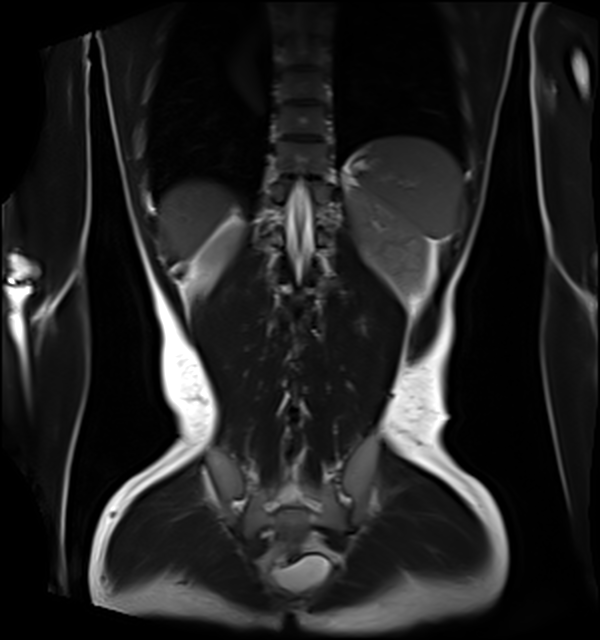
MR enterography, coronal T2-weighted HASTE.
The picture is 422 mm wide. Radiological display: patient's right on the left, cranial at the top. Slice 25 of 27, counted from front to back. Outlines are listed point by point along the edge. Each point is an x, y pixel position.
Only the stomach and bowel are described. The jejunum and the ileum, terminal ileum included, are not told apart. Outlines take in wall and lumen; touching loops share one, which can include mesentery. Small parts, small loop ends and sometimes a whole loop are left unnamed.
{"stomach": "outline 360,150 373,158 373,167 369,171 350,175 344,171 344,166 348,158", "rectum": "outline 310,550 323,552 333,562 329,579 321,587 303,595 290,595 276,587 268,575 272,562"}